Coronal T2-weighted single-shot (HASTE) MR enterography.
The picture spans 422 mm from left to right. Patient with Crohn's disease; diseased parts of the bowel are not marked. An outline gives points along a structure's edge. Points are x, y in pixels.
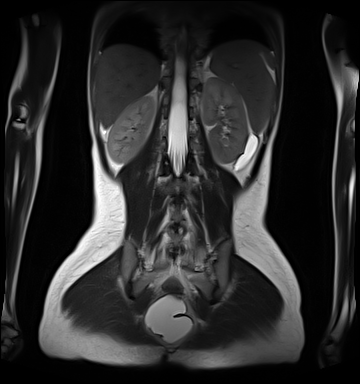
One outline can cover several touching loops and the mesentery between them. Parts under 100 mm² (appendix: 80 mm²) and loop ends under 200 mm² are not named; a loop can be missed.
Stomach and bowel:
- Descending colon: outline 251,132 255,134 259,139 257,149 248,164 243,169 235,172 233,170 233,164 243,151 248,135
- Rectum: outline 166,294 183,300 187,307 187,314 193,320 191,331 180,340 171,344 164,342 158,335 152,333 143,322 143,316 148,306